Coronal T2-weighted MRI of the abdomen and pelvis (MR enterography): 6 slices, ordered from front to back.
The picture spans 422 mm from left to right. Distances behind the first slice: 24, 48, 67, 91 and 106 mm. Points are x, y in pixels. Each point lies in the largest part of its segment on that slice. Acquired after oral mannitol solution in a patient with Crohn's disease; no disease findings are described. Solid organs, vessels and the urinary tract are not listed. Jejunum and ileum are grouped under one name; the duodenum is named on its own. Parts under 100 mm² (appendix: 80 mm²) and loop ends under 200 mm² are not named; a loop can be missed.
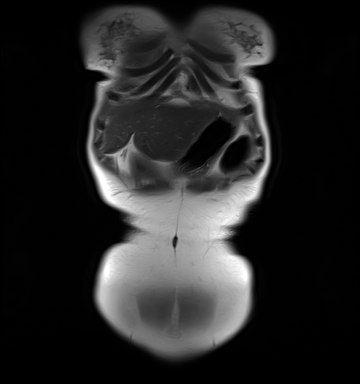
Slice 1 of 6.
Stomach (201, 157), transverse colon (238, 152).
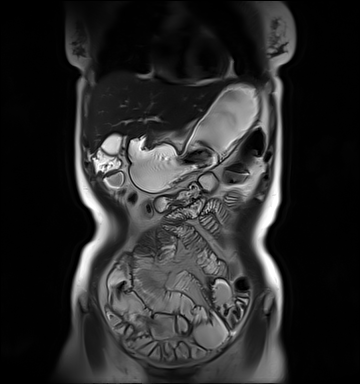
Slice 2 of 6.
Stomach (154, 169), small intestine (jejunum and ileum) (112, 281), transverse colon (207, 183), descending colon (241, 284), sigmoid colon (233, 309).
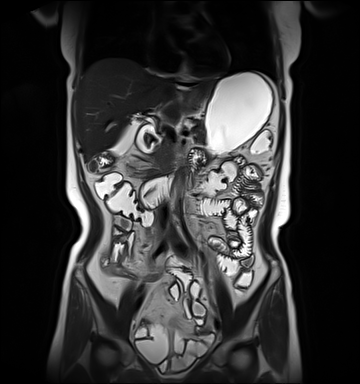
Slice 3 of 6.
Stomach (241, 102), duodenum (154, 192), small intestine (jejunum and ileum) (251, 214), appendix (123, 272), cecum (110, 261), ascending colon (120, 225), transverse colon (119, 195), descending colon (241, 283), sigmoid colon (199, 311).
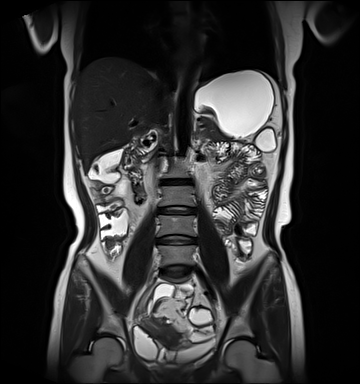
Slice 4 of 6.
Stomach (241, 101), duodenum (133, 151), small intestine (jejunum and ileum) (251, 229), cecum (112, 249), ascending colon (114, 219), transverse colon (265, 141), descending colon (245, 246), sigmoid colon (199, 315).
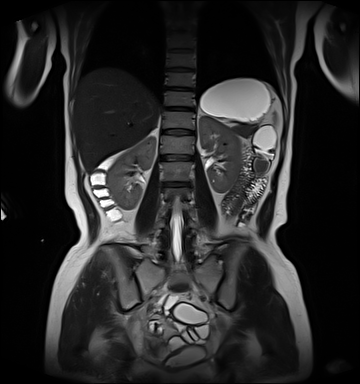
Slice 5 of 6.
Stomach (245, 99), small intestine (jejunum and ileum) (171, 301), ascending colon (97, 180), descending colon (264, 141), sigmoid colon (185, 312), rectum (183, 357).
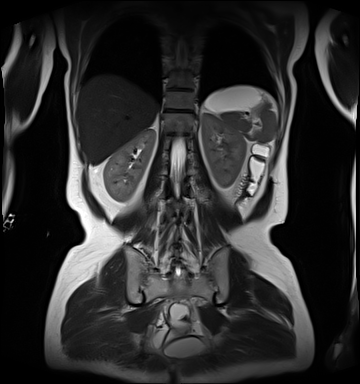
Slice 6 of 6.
Stomach (242, 98), small intestine (jejunum and ileum) (159, 329), descending colon (257, 162), sigmoid colon (176, 308), rectum (178, 345).
In order along the tract: stomach on slices 1, 2, 3, 4, 5 and 6; duodenum on slices 3 and 4; small intestine (jejunum and ileum) on slices 2, 3, 4, 5 and 6; appendix on slice 3; cecum on slices 3 and 4; ascending colon on slices 3, 4 and 5; transverse colon on slices 1, 2, 3 and 4; descending colon on slices 2, 3, 4, 5 and 6; sigmoid colon on slices 2, 3, 4, 5 and 6; rectum on slices 5 and 6.